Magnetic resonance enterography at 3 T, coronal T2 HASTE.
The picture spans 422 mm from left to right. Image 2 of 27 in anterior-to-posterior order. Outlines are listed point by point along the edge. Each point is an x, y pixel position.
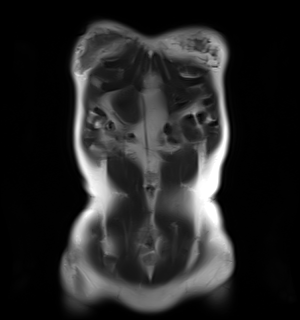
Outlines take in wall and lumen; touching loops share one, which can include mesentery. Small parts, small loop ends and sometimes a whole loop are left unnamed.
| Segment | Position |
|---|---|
| stomach | outline 131,89 135,90 138,98 138,119 135,122 124,120 112,105 112,99 118,93 128,92; outline 178,97 188,100 188,103 182,108 174,109 174,100 |
| transverse colon | outline 96,107 100,107 107,114 110,120 113,122 115,129 123,131 126,134 133,133 136,137 136,140 134,142 130,142 124,138 121,139 119,137 109,134 103,127 101,129 97,129 95,127 96,122 94,114 94,109; outline 198,112 204,112 206,115 204,121 197,124 197,127 201,133 198,139 188,140 181,136 180,140 177,143 171,143 167,140 164,143 161,143 157,140 157,136 163,130 163,127 166,123 177,124 185,115 195,115 |